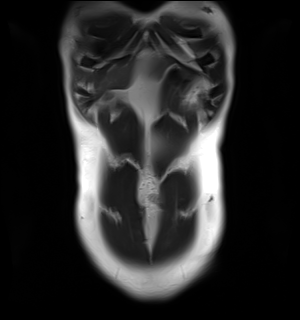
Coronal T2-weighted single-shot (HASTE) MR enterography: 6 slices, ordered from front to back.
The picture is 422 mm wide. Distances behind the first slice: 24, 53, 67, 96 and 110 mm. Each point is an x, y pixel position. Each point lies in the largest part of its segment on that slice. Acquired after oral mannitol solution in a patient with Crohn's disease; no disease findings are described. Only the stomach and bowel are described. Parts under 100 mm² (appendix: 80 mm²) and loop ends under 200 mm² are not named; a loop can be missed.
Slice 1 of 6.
Stomach (178, 82).
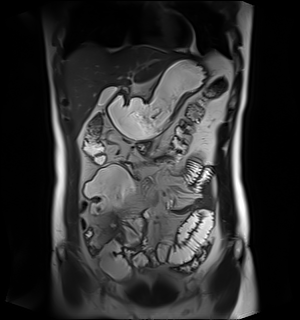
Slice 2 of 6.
Stomach (139, 119), small bowel (209, 226), transverse colon (195, 111), sigmoid colon (190, 267).
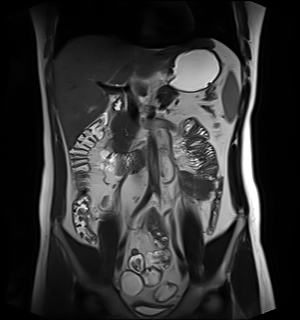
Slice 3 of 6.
Stomach (193, 70), duodenum (133, 161), small bowel (188, 126), cecum (80, 223), ascending colon (80, 154), descending colon (216, 204), sigmoid colon (166, 291).
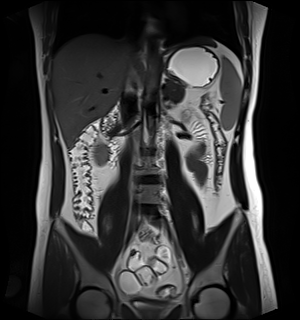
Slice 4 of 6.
Stomach (197, 66), duodenum (110, 119), small bowel (141, 263), cecum (83, 224), ascending colon (83, 203), descending colon (220, 143), sigmoid colon (165, 292).
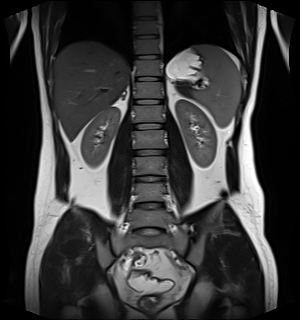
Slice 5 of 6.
Stomach (187, 64), small bowel (127, 264), sigmoid colon (140, 280), rectum (148, 302).
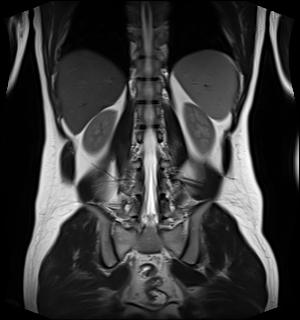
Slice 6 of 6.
Sigmoid colon (146, 270), rectum (156, 297).
Course from stomach to rectum: stomach on slices 1, 2, 3, 4 and 5; duodenum on slices 3 and 4; small bowel on slices 2, 3, 4 and 5; cecum on slices 3 and 4; ascending colon on slices 3 and 4; transverse colon on slice 2; descending colon on slices 3 and 4; sigmoid colon on slices 2, 3, 4, 5 and 6; rectum on slices 5 and 6.